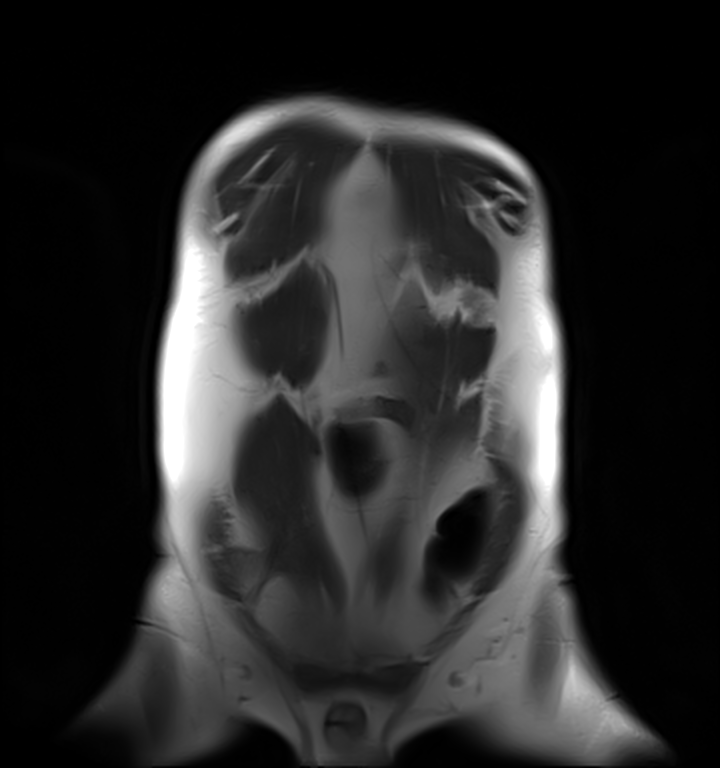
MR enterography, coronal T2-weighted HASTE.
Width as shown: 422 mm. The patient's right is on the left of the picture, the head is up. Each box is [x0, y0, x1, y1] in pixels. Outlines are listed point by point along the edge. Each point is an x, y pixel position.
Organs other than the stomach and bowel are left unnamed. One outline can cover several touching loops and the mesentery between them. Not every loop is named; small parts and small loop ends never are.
This slice shows the small intestine, the descending colon to the left of the midline and the sigmoid colon.
Bowel segments:
- Small intestine: box [238, 556, 263, 587]; box [374, 398, 403, 419]
- Descending colon: box [420, 488, 491, 603]
- Sigmoid colon: box [328, 424, 383, 497]